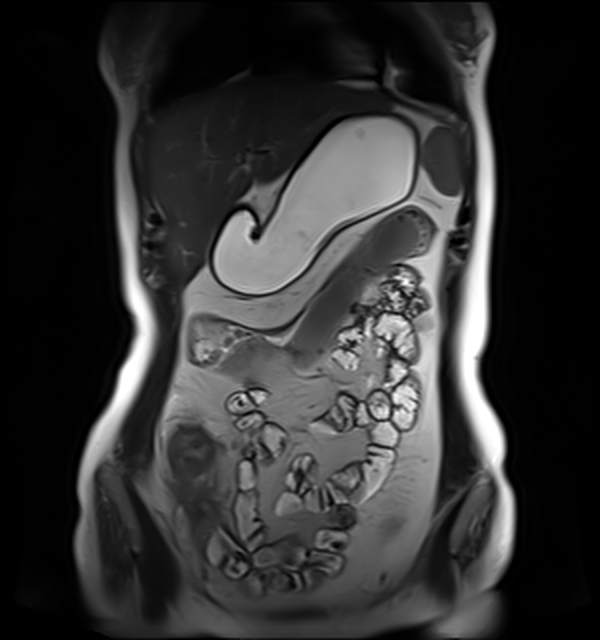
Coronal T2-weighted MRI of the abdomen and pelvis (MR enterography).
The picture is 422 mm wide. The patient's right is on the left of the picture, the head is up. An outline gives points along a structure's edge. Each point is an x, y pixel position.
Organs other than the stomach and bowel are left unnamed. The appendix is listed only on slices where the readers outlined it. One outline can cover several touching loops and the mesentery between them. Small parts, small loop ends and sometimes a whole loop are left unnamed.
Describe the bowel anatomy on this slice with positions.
Seen on this image: the stomach on both sides of the midline, the small intestine (jejunum and ileum) on both sides of the midline, the cecum to the right of the midline, the ascending colon to the right of the midline, the transverse colon on both sides of the midline and the sigmoid colon to the left of the midline.
The stomach is seen at outline 350,114 397,114 417,128 419,165 411,195 405,201 336,233 315,263 297,281 273,295 242,297 222,287 210,271 208,252 226,214 236,206 249,206 255,210 259,221 265,222 280,188 298,160 332,122.
The small intestine (jejunum and ileum) appears in 2 parts: outline 206,440 211,440 213,459 211,465 204,469 196,467 180,452 191,450; outline 400,264 411,266 421,274 421,287 429,302 425,311 435,320 429,331 417,334 421,351 419,359 411,366 411,373 421,386 417,421 409,431 401,434 395,448 397,455 393,469 383,487 373,497 355,506 357,521 349,530 349,543 343,550 343,571 324,579 315,589 254,595 248,591 245,579 232,581 210,565 200,555 198,544 190,533 192,500 204,486 215,496 225,527 234,529 234,470 250,436 234,427 234,418 226,411 224,402 232,392 252,386 269,392 259,409 270,422 279,424 287,432 287,443 271,463 257,466 257,509 265,524 265,541 268,544 281,542 290,550 298,546 311,548 316,530 326,523 324,516 298,509 278,517 274,513 274,502 286,489 284,476 290,462 300,454 311,454 315,460 307,474 314,486 321,486 346,464 366,457 368,434 363,427 332,435 323,429 308,427 308,424 334,405 340,390 363,400 370,390 382,385 386,360 376,357 376,344 371,339 355,348 359,354 359,367 355,371 342,369 332,361 330,352 336,345 336,338 358,319 357,315 352,315 352,308 375,304 380,297 378,284 388,277 386,270.
The cecum lies at outline 176,456 183,456 201,472 197,493 191,499 182,499 176,491 178,482 172,469 172,460.
The ascending colon is seen at outline 184,424 199,424 207,432 209,439 170,457 168,440.
The transverse colon is seen at outline 402,206 417,206 435,222 435,235 429,249 399,265 390,265 385,273 368,281 361,292 363,297 351,308 329,351 312,361 309,367 294,365 294,356 287,349 272,353 261,369 247,379 234,379 207,365 200,367 188,361 188,320 194,314 213,314 246,328 275,328 287,322 322,287 360,238 382,216.
Sigmoid colon: outline 384,518 403,518 405,520 401,533 393,541 387,543 382,541 378,533 380,522.